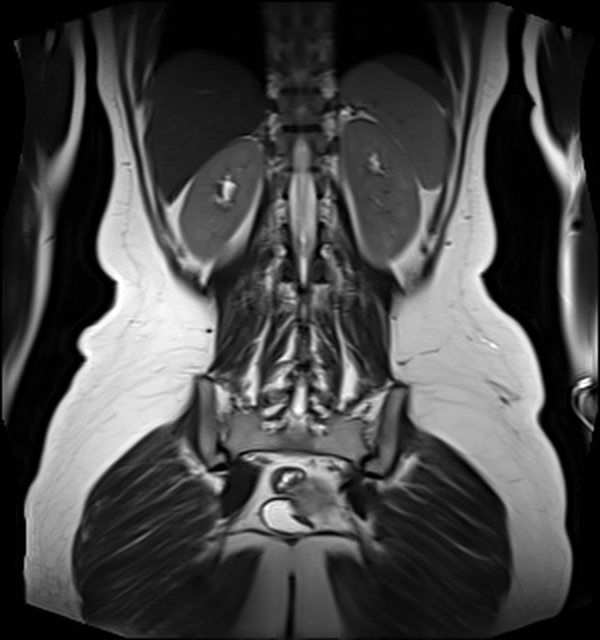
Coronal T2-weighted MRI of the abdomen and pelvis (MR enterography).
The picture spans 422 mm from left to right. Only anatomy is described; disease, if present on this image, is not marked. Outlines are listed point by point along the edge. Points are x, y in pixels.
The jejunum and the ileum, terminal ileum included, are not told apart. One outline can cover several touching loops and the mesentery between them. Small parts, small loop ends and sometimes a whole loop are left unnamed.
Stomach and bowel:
- Sigmoid colon: outline 280,466 295,466 303,470 303,481 283,493 272,491 270,476
- Rectum: outline 284,496 295,500 299,513 311,520 311,533 302,535 272,531 258,519 258,510 264,500